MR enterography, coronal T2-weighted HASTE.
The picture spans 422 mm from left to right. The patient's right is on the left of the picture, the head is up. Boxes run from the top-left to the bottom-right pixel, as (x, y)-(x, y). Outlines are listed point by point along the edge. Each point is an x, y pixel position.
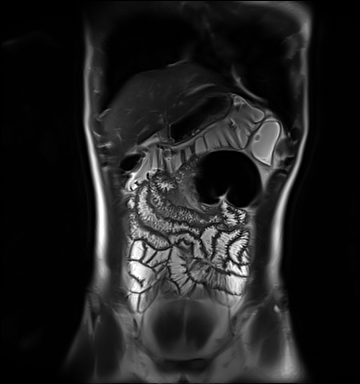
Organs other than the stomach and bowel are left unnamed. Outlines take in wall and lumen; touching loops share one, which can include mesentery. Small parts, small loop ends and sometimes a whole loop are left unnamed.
This slice shows the stomach, the small bowel on both sides of the midline, the transverse colon on both sides of the midline, the descending colon to the left of the midline and the sigmoid colon.
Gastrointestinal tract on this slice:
- Stomach: outline (213, 93) (224, 93) (233, 96) (232, 101) (234, 104) (229, 113) (185, 142) (176, 145) (169, 143) (164, 135) (168, 124) (190, 110) (207, 95)
- Small bowel: outline (199, 157) (201, 160) (193, 177) (193, 182) (191, 178) (186, 176) (178, 183) (177, 190) (185, 196) (193, 207) (195, 207) (199, 201) (213, 205) (219, 199) (222, 199) (226, 200) (231, 206) (247, 212) (249, 220) (244, 227) (248, 229) (250, 234) (248, 244) (251, 257) (250, 273) (244, 292) (239, 301) (233, 305) (222, 304) (210, 298) (194, 299) (183, 295) (164, 296) (159, 293) (143, 312) (130, 311) (126, 304) (125, 230) (127, 223) (123, 195) (132, 193) (131, 191) (134, 191) (160, 172) (174, 175) (185, 165) (192, 163)
- Transverse colon: outline (238, 94) (251, 105) (261, 107) (267, 116) (263, 123) (255, 130) (246, 148) (211, 150) (196, 157) (192, 162) (185, 164) (177, 172) (160, 171) (134, 190) (129, 191) (124, 187) (120, 178) (119, 165) (125, 156) (151, 143) (158, 143) (172, 148) (181, 148) (190, 144) (208, 129) (224, 125) (229, 121) (234, 112) (235, 104) (233, 97)
- Descending colon: outline (268, 116) (273, 116) (279, 122) (281, 127) (280, 135) (274, 147) (272, 165) (270, 167) (266, 167) (261, 164) (248, 150) (248, 146) (256, 130) (264, 123)
- Sigmoid colon: box (194, 150)-(261, 208)